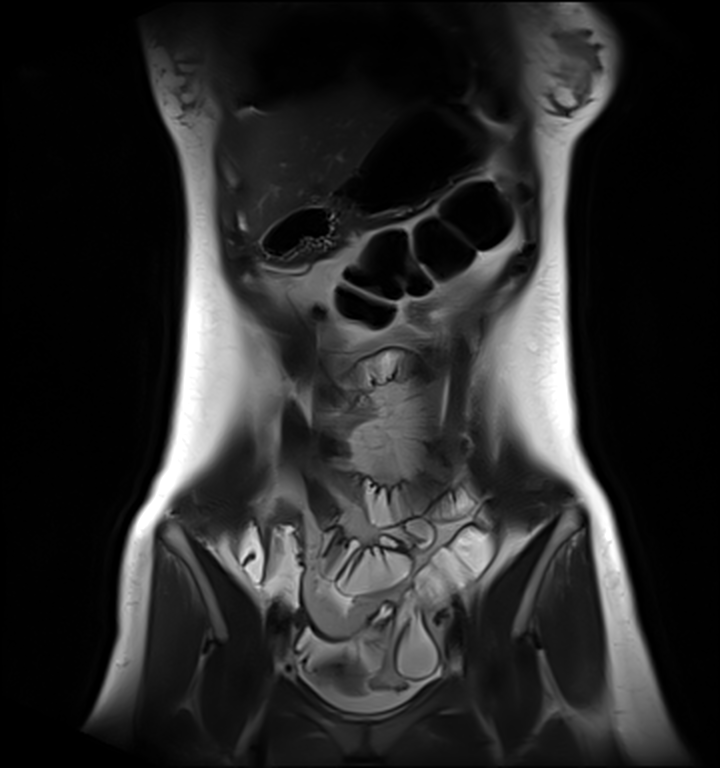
MR enterography, coronal T2-weighted HASTE.
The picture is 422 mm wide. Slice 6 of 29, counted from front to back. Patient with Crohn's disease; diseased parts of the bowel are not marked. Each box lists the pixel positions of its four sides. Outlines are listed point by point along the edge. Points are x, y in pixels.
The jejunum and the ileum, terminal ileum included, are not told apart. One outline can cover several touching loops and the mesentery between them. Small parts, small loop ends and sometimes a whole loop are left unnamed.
The slice passes through the stomach on both sides of the midline, the small bowel on both sides of the midline, the cecum on the patient's right, the transverse colon and the sigmoid colon.
The stomach is seen at outline (418, 110) (471, 118) (485, 126) (495, 147) (483, 171) (456, 183) (433, 205) (409, 219) (350, 231) (337, 251) (307, 269) (272, 269) (256, 259) (254, 240) (268, 224) (302, 204) (329, 200) (370, 148) (398, 120).
The small bowel is seen at outline (304, 314) (313, 320) (315, 359) (334, 384) (345, 378) (362, 356) (401, 346) (402, 332) (433, 342) (441, 350) (439, 367) (445, 372) (441, 411) (435, 419) (440, 424) (450, 418) (459, 420) (471, 442) (471, 467) (485, 488) (475, 513) (435, 526) (433, 545) (415, 554) (413, 571) (401, 585) (355, 600) (343, 624) (343, 633) (348, 636) (364, 625) (380, 602) (401, 600) (385, 665) (377, 675) (369, 677) (360, 677) (341, 661) (326, 661) (306, 675) (292, 651) (296, 628) (282, 608) (252, 583) (262, 581) (268, 559) (260, 526) (272, 515) (278, 500) (287, 500) (303, 516) (303, 605) (322, 625) (324, 602) (320, 590) (326, 582) (320, 550) (324, 538) (310, 511) (302, 474) (284, 457) (288, 402) (299, 402) (301, 419) (311, 420) (318, 433) (320, 390) (302, 369) (294, 343) (298, 320), excluding the area inside outline (390, 382) (411, 382) (418, 390) (425, 390) (425, 411) (429, 417) (421, 438) (427, 465) (413, 479) (388, 485) (363, 471) (344, 467) (350, 459) (350, 446) (344, 438) (372, 415) (374, 404) (368, 390) and outline (334, 492) (361, 506) (367, 523) (377, 530) (371, 543) (364, 543) (346, 533) (340, 523) (342, 508).
Cecum: box left=228, top=518, right=267, bottom=583.
Transverse colon: outline (472, 180) (493, 180) (511, 204) (515, 221) (507, 239) (489, 251) (480, 251) (459, 275) (434, 281) (433, 289) (425, 295) (386, 299) (360, 289) (368, 298) (395, 308) (393, 321) (383, 329) (366, 329) (342, 317) (334, 307) (332, 294) (338, 284) (346, 283) (342, 270) (358, 261) (366, 242) (390, 228) (401, 228) (411, 236) (416, 222) (435, 214) (444, 198).
The sigmoid colon occupies outline (484, 502) (493, 504) (501, 524) (499, 553) (481, 579) (454, 593) (443, 609) (422, 613) (415, 620) (433, 636) (441, 663) (433, 677) (412, 683) (394, 669) (394, 624) (400, 619) (402, 598) (414, 572) (462, 524) (469, 522).